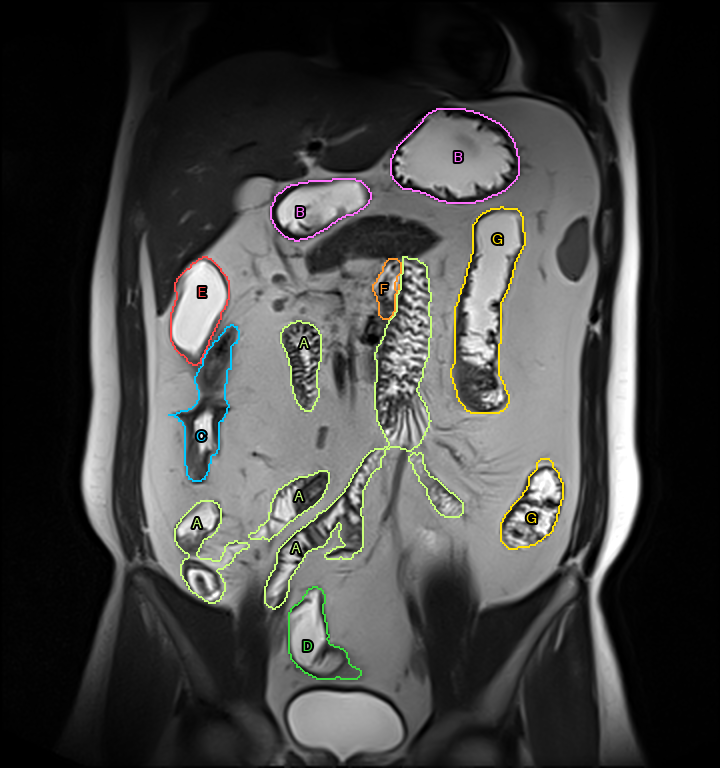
Bowel MRI (enterography), T2-weighted, coronal plane, with regions outlined and lettered.
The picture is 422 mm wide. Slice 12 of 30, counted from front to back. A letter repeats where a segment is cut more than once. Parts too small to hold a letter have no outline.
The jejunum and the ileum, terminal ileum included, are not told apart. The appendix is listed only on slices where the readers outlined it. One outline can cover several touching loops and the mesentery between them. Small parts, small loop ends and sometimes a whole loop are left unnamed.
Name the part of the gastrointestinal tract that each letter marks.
A: small intestine (jejunum and ileum)
B: stomach
C: cecum
D: sigmoid colon
E: ascending colon
F: duodenum
G: descending colon